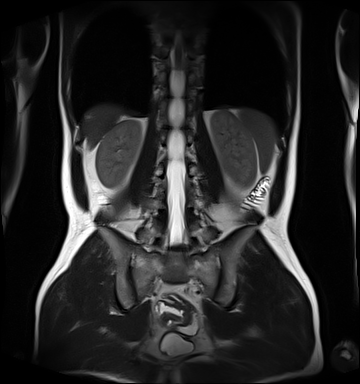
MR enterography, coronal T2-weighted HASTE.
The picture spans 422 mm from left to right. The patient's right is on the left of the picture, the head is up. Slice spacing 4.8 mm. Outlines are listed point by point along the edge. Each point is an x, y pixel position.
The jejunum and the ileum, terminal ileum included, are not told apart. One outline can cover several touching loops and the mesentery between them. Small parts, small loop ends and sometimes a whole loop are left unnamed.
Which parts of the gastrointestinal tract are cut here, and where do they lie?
Seen on this image: the small intestine, the sigmoid colon and the rectum.
Small intestine, 2 separate parts: outline (166, 295) (175, 295) (193, 304) (196, 306) (196, 308) (191, 311) (183, 310) (182, 315) (176, 317) (179, 319) (179, 322) (172, 320) (170, 324) (165, 324) (162, 322) (158, 313) (153, 307) (157, 300) (165, 301) (168, 305) (175, 305) (170, 298) (165, 296); outline (264, 177) (270, 178) (271, 182) (263, 200) (258, 205) (244, 208) (242, 205) (244, 199) (250, 193) (258, 181).
The sigmoid colon lies at outline (190, 312) (197, 312) (200, 317) (200, 321) (194, 322) (189, 325) (182, 324) (182, 316).
Rectum: outline (194, 323) (198, 326) (197, 333) (191, 338) (195, 345) (194, 350) (186, 355) (174, 358) (164, 357) (158, 348) (161, 336) (179, 324) (189, 326).